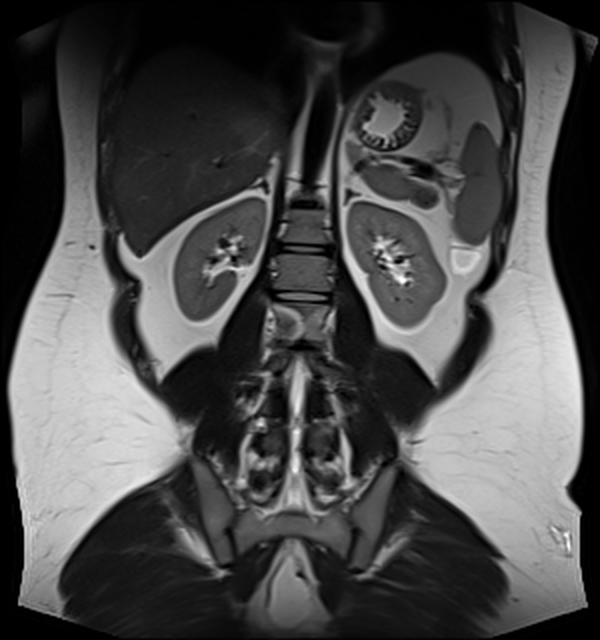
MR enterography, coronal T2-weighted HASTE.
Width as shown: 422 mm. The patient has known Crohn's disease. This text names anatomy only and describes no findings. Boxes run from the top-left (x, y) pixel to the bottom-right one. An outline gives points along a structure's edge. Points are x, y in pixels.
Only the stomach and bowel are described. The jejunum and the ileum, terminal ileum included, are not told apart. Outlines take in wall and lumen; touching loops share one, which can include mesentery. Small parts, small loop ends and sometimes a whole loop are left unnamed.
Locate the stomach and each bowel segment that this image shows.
This slice shows the stomach on the patient's left, the descending colon on the patient's left and the rectum.
The stomach is seen at box (352, 80) to (423, 151).
Descending colon: box (448, 240) to (483, 275).
Rectum: box (264, 554) to (313, 631).